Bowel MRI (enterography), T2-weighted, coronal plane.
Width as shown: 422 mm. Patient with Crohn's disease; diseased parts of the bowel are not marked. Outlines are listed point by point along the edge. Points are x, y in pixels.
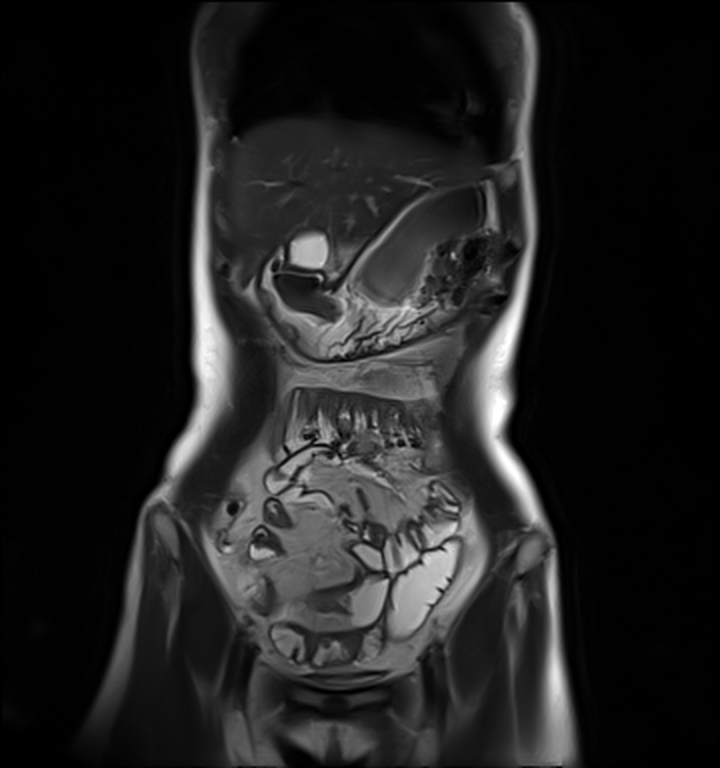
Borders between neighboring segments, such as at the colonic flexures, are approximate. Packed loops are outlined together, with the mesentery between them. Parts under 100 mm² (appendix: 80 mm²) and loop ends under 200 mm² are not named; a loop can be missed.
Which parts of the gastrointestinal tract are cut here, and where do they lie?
The stomach lies at outline 486,176 497,182 499,209 505,224 503,287 480,295 447,331 432,333 381,355 324,365 296,353 270,325 256,299 254,278 282,238 290,264 323,270 329,281 335,282 356,250 400,202 432,186 471,182.
The small intestine lies in 3 separate regions: outline 300,446 327,446 337,450 340,458 345,458 350,452 363,456 382,446 419,446 427,452 425,465 433,468 435,473 428,477 415,469 406,469 394,475 393,481 405,494 405,499 402,499 395,491 373,479 347,469 340,471 335,465 324,465 314,459 309,466 311,473 307,489 327,492 333,498 333,513 311,503 284,503 285,511 293,518 293,529 271,529 287,548 287,555 244,563 244,550 254,524 268,525 262,519 262,504 264,498 272,494 264,489 262,474 268,466 283,464; outline 260,572 267,572 279,594 275,613 267,617 250,609 248,596 244,593 244,586; outline 430,480 443,480 461,498 463,517 451,537 420,553 391,580 391,593 383,612 385,645 381,655 333,669 308,669 286,663 268,639 270,622 293,618 312,630 352,629 337,615 322,613 306,603 308,590 341,584 354,577 356,562 342,551 342,544 346,538 360,538 344,527 342,518 351,518 358,526 366,518 377,520 388,532 395,532 402,518 413,518 424,509 426,484.
The appendix lies at outline 226,524 229,524 231,527 225,535 230,542 235,544 233,551 229,555 227,553 218,553 218,550 214,547 216,532.
The cecum occupies outline 230,494 239,494 247,502 245,511 231,525 226,523 215,535 208,535 206,522 214,513 214,506 222,496.
The transverse colon is seen at outline 294,388 329,388 390,400 439,398 441,429 431,432 431,439 425,444 427,451 419,445 382,445 369,453 350,449 345,457 340,457 335,443 324,443 300,445 283,463 274,463 268,446 274,435 276,414.
Sigmoid colon: outline 452,536 461,536 467,542 455,579 421,629 405,641 390,641 386,637 384,612 390,601 392,580 420,554.